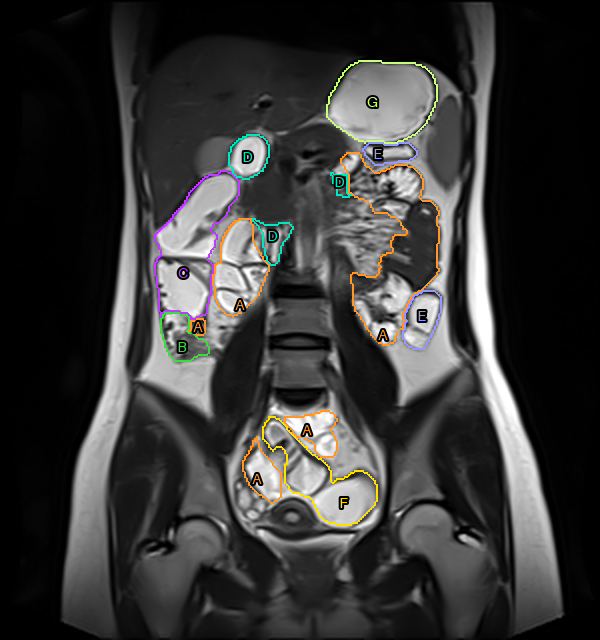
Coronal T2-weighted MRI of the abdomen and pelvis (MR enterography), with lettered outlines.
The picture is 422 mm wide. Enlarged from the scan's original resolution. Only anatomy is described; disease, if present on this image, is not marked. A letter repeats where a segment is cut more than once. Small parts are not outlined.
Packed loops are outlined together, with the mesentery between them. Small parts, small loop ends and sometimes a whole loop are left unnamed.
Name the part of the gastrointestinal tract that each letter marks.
A: jejunum/ileum
B: cecum
C: ascending colon
D: duodenum
E: descending colon
F: sigmoid colon
G: stomach